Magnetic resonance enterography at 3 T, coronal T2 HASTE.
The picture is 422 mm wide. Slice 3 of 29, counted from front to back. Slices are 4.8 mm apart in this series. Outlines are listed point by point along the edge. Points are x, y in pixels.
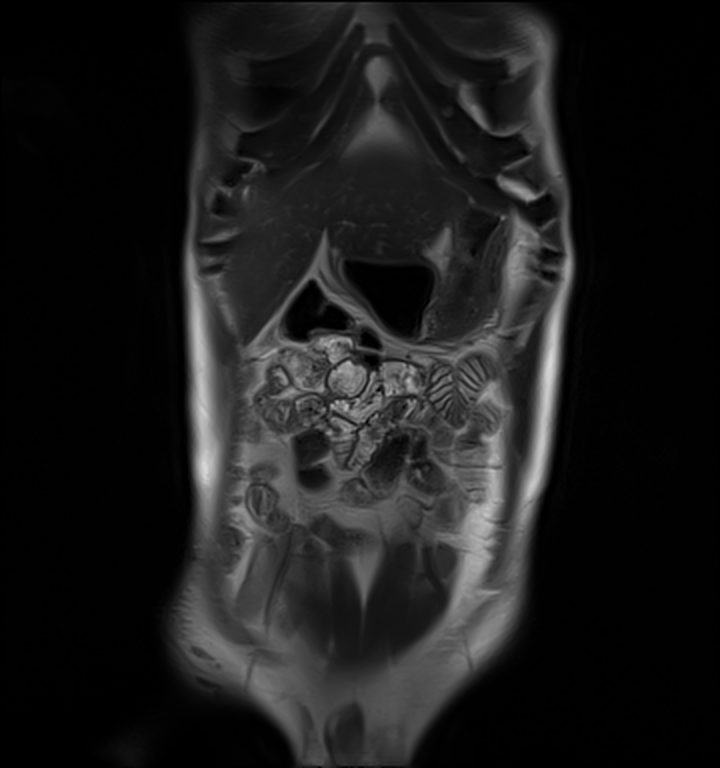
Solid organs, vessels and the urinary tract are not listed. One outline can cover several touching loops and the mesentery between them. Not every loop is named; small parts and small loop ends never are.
Seen on this image: the stomach, the small bowel on both sides of the midline and the transverse colon.
Stomach and bowel:
- Stomach: outline 468,208 503,212 509,220 509,241 497,270 491,309 485,319 461,337 439,343 410,343 394,337 336,279 332,271 334,258 350,252 419,252 445,276 452,261 452,224
- Small bowel: outline 260,466 271,468 267,481 275,488 279,505 289,516 291,527 287,531 274,531 258,523 246,507 246,488 254,468; outline 312,346 324,350 335,346 342,354 355,354 370,366 382,358 401,358 424,366 443,360 455,366 470,354 483,354 491,371 473,404 478,414 491,420 491,427 477,434 483,459 479,463 464,463 458,457 458,442 469,425 459,429 445,423 422,425 419,429 425,436 423,455 439,468 443,478 437,491 416,489 402,471 391,493 369,505 352,505 344,501 340,492 356,472 342,469 329,455 323,458 329,472 327,485 306,489 296,477 294,434 272,429 256,411 254,396 278,350 309,352
- Transverse colon: outline 308,280 315,280 330,300 377,334 381,349 375,352 375,363 368,363 347,335 324,333 305,343 296,343 276,333 274,326 284,308